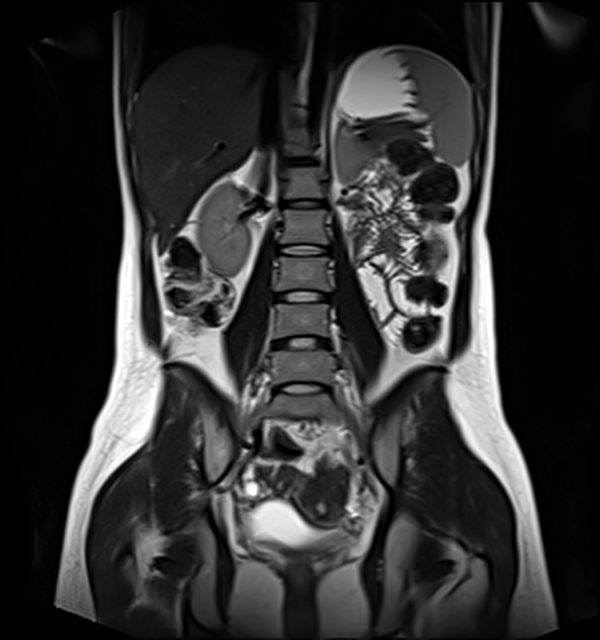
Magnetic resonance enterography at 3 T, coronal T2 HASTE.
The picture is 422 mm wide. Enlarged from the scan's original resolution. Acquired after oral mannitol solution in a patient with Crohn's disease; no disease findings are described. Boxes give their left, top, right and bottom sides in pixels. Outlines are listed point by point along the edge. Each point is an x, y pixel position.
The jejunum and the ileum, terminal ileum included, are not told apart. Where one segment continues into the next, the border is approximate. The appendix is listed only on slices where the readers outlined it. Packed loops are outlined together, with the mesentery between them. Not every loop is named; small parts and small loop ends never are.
The slice passes through the stomach to the left of the midline, the duodenum to the right of the midline, the small bowel on both sides of the midline, the ascending colon to the right of the midline, the descending colon to the left of the midline, the sigmoid colon and the rectum.
Stomach: box left=332, top=46, right=417, bottom=123.
The duodenum is seen at box left=224, top=160, right=255, bottom=187.
The small bowel lies in 2 separate regions: outline (248, 462) (253, 462) (256, 468) (261, 466) (259, 475) (266, 486) (275, 488) (273, 495) (252, 497) (244, 493) (242, 470); outline (380, 156) (387, 158) (399, 170) (400, 176) (408, 172) (419, 174) (417, 179) (411, 180) (407, 195) (417, 206) (419, 217) (424, 222) (433, 222) (431, 233) (419, 240) (415, 252) (417, 267) (423, 268) (425, 273) (412, 275) (403, 286) (403, 293) (410, 302) (427, 302) (427, 313) (410, 317) (405, 322) (395, 347) (382, 335) (382, 328) (356, 277) (348, 218) (358, 212) (349, 205) (334, 203) (338, 190).
The ascending colon lies at box left=160, top=234, right=237, bottom=329.
The descending colon is seen at outline (406, 138) (423, 142) (436, 162) (451, 164) (459, 176) (459, 195) (451, 202) (455, 217) (447, 225) (437, 222) (449, 250) (449, 257) (439, 272) (439, 277) (447, 284) (447, 301) (441, 309) (431, 312) (434, 318) (441, 318) (441, 331) (437, 339) (419, 353) (408, 353) (402, 347) (402, 332) (410, 318) (421, 318) (428, 313) (428, 302) (425, 299) (410, 301) (404, 293) (404, 286) (412, 276) (426, 273) (423, 267) (418, 267) (416, 252) (420, 240) (432, 233) (434, 222) (420, 217) (418, 206) (408, 195) (410, 184) (420, 174) (408, 171) (400, 175) (400, 170) (386, 155) (390, 142).
The sigmoid colon lies in 3 separate regions: box left=260, top=464, right=309, bottom=497; box left=262, top=426, right=301, bottom=459; box left=316, top=456, right=351, bottom=503.
Rectum: box left=286, top=562, right=313, bottom=587.